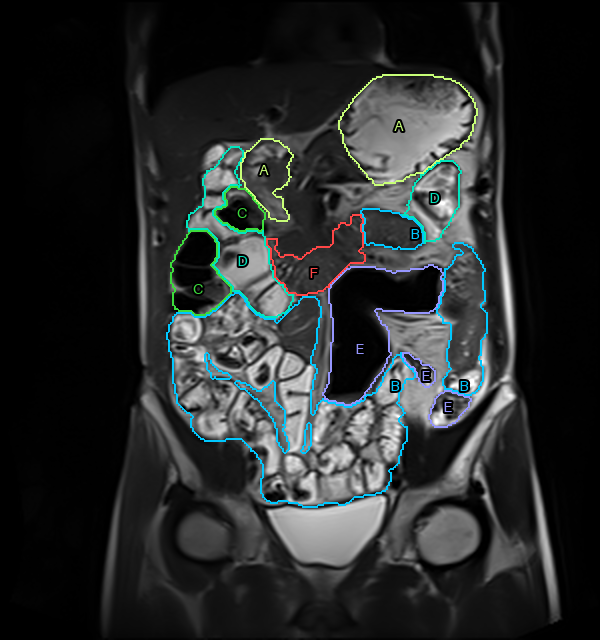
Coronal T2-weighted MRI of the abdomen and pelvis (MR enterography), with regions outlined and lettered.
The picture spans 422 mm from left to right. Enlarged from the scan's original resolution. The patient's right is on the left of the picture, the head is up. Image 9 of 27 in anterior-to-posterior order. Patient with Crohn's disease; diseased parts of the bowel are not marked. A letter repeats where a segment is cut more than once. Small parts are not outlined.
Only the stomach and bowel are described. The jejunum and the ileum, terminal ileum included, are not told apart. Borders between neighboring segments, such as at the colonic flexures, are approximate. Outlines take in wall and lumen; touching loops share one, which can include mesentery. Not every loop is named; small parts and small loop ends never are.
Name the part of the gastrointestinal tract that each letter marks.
A: stomach
B: small bowel
C: ascending colon
D: transverse colon
E: sigmoid colon
F: duodenum